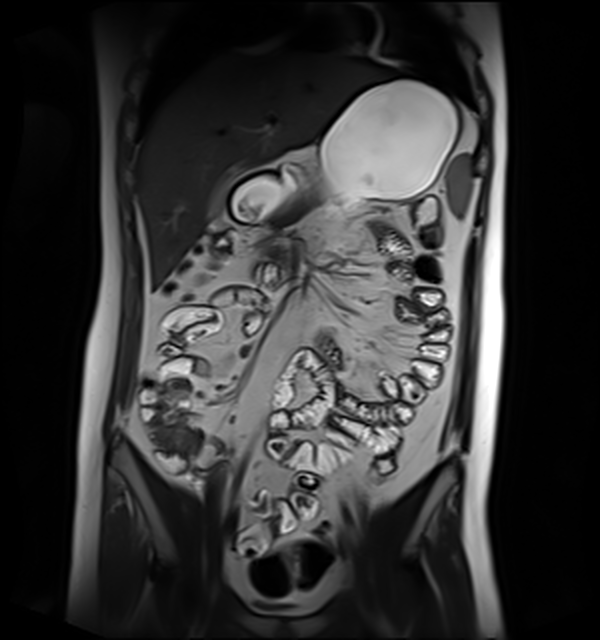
Bowel MRI (enterography), T2-weighted, coronal plane.
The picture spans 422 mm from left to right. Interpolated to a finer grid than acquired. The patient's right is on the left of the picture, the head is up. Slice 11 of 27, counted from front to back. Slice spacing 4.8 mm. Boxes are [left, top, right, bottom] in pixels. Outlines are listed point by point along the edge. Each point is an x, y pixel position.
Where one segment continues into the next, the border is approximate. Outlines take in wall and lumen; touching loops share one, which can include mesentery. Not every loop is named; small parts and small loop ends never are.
Stomach, 2 separate parts: box [226, 162, 307, 225]; box [316, 76, 463, 213].
Duodenum: box [250, 260, 285, 285].
Small intestine, 5 separate parts: outline 230,284 259,284 267,294 267,315 261,329 246,337 242,333 242,316 246,310 241,305 224,307 223,327 185,348 186,354 201,356 209,362 209,375 200,377 190,373 187,376 189,381 183,377 170,377 165,383 158,383 158,366 162,358 156,348 164,339 158,325 162,316 182,302 203,304 212,292; outline 162,406 172,410 191,410 195,414 191,423 197,429 190,429 185,423 166,427 162,423; outline 190,454 201,454 199,457 211,464 201,489 196,489 181,477 168,473 162,465 166,462 173,464 178,458 187,460; outline 412,286 441,288 445,292 445,307 451,314 451,353 443,364 443,379 439,387 430,391 425,401 415,408 415,417 409,425 401,428 403,441 395,449 374,455 371,449 360,443 353,450 353,457 321,482 317,488 321,509 315,519 302,521 295,531 280,535 267,553 255,559 236,555 232,549 236,532 260,521 260,516 248,507 248,500 260,488 267,488 274,498 285,496 294,475 291,469 270,459 264,451 274,382 290,356 302,346 317,350 318,336 327,334 343,354 343,369 335,372 343,387 364,402 383,402 386,398 378,389 378,372 385,370 392,376 407,372 422,341 424,328 421,325 402,323 394,315 394,298 398,294 407,294, excluding the area inside outline 300,370 309,374 317,391 305,403 290,407 296,397 294,380 and outline 316,428 323,428 323,439 317,443 290,435 290,430; outline 370,220 381,220 393,226 409,240 413,248 411,283 400,281 384,269 388,258 376,249 376,240 368,229.
The appendix occupies box [210, 436, 227, 457].
The cecum occupies outline 148,414 157,414 166,428 178,424 185,424 190,430 201,428 205,432 203,451 190,453 187,459 182,459 180,451 177,461 173,463 160,459 152,449 152,438 140,417.
Ascending colon: outline 144,376 156,384 165,384 170,378 183,378 191,382 191,407 172,409 160,403 157,413 140,415 138,384.
The transverse colon is seen at box [208, 230, 235, 259].
Descending colon, 2 separate parts: box [404, 192, 445, 251]; box [412, 254, 443, 283].
The sigmoid colon lies in 2 separate regions: outline 322,520 331,522 329,543 335,561 321,581 311,591 294,589 281,599 262,597 248,581 248,564 284,544 300,538 313,538 312,530; box [370, 452, 397, 479].